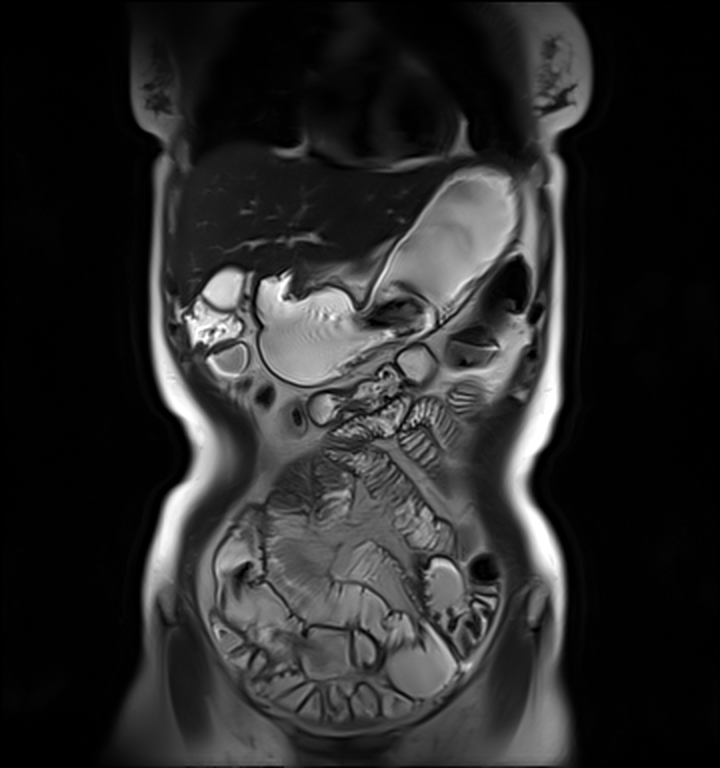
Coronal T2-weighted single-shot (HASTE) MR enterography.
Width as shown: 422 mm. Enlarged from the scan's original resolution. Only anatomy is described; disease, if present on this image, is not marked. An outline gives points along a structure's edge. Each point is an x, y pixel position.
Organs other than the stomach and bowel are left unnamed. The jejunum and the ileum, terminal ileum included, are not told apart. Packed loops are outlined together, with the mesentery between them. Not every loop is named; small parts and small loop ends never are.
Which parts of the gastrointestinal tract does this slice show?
Seen on this image: the stomach on both sides, the jejunum/ileum on both sides, the transverse colon on both sides, the descending colon on the left side and the sigmoid colon on the left side.
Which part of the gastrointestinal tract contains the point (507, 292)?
Transverse colon.
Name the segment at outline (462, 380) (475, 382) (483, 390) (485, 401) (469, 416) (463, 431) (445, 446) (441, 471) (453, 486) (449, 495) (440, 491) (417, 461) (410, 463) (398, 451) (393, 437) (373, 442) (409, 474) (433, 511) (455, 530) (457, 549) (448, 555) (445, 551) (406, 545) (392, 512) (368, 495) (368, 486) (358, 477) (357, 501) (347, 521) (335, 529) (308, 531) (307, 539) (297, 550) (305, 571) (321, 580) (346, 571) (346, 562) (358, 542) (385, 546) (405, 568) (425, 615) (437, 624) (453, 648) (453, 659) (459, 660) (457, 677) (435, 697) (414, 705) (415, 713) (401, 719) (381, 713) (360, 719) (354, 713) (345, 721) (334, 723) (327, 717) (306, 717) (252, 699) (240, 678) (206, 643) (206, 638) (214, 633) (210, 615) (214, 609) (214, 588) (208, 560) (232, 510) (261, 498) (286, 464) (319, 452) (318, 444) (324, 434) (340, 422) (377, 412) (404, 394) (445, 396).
Jejunum/ileum.
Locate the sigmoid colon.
Outline (436, 552) (457, 564) (464, 590) (469, 592) (474, 582) (499, 584) (499, 609) (491, 633) (467, 659) (456, 653) (438, 624) (424, 611) (418, 589) (420, 578) (412, 556) (421, 554) (421, 563) (425, 564) (426, 558).